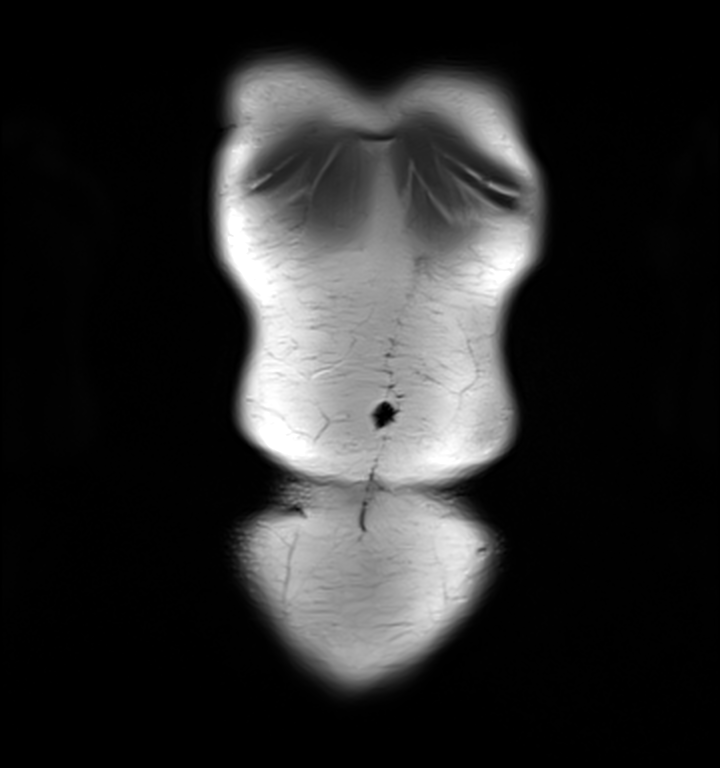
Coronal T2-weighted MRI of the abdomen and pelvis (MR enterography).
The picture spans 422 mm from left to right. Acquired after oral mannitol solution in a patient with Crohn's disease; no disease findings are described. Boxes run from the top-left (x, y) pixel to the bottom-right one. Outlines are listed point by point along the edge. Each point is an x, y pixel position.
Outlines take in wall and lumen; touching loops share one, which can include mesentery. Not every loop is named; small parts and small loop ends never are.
No stomach, small bowel, colon or rectum is identified on this slice.